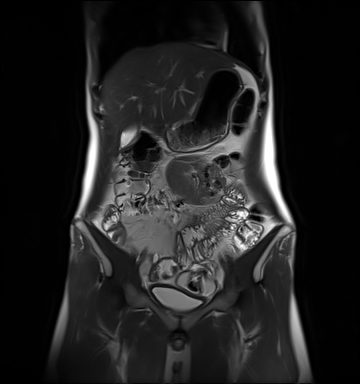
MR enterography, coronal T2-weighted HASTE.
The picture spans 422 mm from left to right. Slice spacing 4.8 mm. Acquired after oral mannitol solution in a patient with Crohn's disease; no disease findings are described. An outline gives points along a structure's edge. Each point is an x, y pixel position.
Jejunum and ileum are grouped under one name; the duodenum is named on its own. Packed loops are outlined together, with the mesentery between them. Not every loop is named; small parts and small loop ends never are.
This slice shows the stomach, the small bowel on both sides of the midline, the transverse colon on both sides of the midline, the descending colon on the patient's left and the sigmoid colon.
{"stomach": "outline 226,68 236,70 243,84 242,89 235,97 228,110 227,134 220,141 201,150 190,152 173,151 168,147 164,136 155,131 153,128 155,126 166,128 174,122 192,120 206,81 215,71", "small bowel": "outline 114,202 122,212 120,214 120,221 126,231 125,241 122,245 115,244 108,237 101,225 106,208 108,205 113,204; outline 230,177 240,183 245,193 246,202 244,205 248,209 250,208 247,217 227,235 220,235 217,238 210,258 195,263 185,270 179,270 171,284 160,284 150,281 139,269 140,262 143,258 141,255 157,253 161,257 172,256 176,233 187,225 194,224 200,216 218,202 224,193 223,190 226,188 226,183; outline 181,155 194,155 205,161 201,164 203,170 196,172 200,176 198,190 204,193 207,198 211,199 205,200 205,203 192,204 186,201 184,198 176,194 165,181 165,167 174,158, not counting the area inside outline 190,166 192,166 194,170 196,171 194,173 191,173 190,176 185,175 184,173 185,173 187,171 191,170", "transverse colon": "outline 141,130 152,134 161,149 161,155 148,176 150,188 144,195 148,196 156,191 160,191 162,185 165,185 180,199 185,201 186,210 178,212 171,207 162,206 153,208 148,213 128,215 121,210 121,207 116,202 114,175 120,161 119,153 122,148 129,146 134,141 137,133; outline 234,152 239,154 238,158 230,158 225,167 219,168 220,174 225,178 226,182 223,184 220,190 215,192 212,196 208,196 200,189 200,172 204,170 206,165 213,164 215,162 213,160 214,158 228,155; outline 246,89 251,89 254,92 253,108 244,131 236,135 231,130 232,111 237,99", "descending colon": "outline 255,203 262,207 260,214 264,218 264,222 261,223 264,228 257,242 245,252 241,252 231,243 231,236 248,217 251,212 251,206", "sigmoid colon": "outline 206,260 214,261 217,266 217,290 210,297 200,298 176,286 175,279 179,272 185,271 195,264"}